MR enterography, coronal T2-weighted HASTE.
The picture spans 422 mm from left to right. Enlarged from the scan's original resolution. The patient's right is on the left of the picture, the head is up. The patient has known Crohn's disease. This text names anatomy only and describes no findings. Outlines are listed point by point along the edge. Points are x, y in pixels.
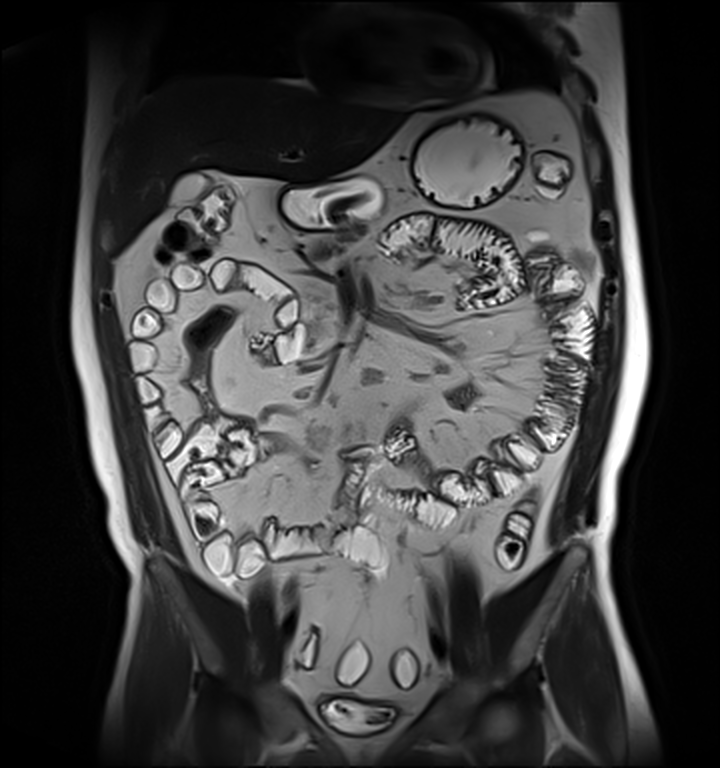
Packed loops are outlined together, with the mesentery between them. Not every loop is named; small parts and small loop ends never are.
{"stomach": "outline 356,172 375,178 385,190 387,205 373,223 331,233 308,233 290,227 278,217 276,196 284,184 333,180; outline 476,110 499,116 519,132 525,144 523,169 515,185 491,205 471,211 436,207 418,193 410,179 412,146 432,124", "small intestine": "outline 416,210 487,220 522,254 547,242 581,272 597,337 577,427 515,493 462,509 447,529 378,511 375,533 395,556 387,577 322,553 220,581 154,449 128,359 144,288 170,267 156,254 255,262 301,302 309,336 301,369 262,367 248,353 246,330 271,330 274,310 247,291 184,291 153,340 151,377 187,430 200,406 182,385 182,330 216,302 239,310 213,354 215,397 252,418 279,406 257,427 285,445 209,488 237,540 270,514 284,526 327,518 344,475 340,452 377,446 396,418 411,422 434,468 465,470 534,411 550,349 534,298 462,311 456,298 474,273 469,263 384,257 378,234, minus the area inside outline 388,462 396,468 411,468 421,487 392,489 376,481 378,472; outline 464,382 471,382 479,395 471,407 460,411 446,403 444,394", "transverse colon": "outline 220,186 235,192 235,205 229,227 217,234 211,253 205,259 196,259 189,251 182,251 177,257 162,259 160,250 172,222 184,208 193,206 204,190; outline 540,148 553,148 567,154 575,166 573,179 565,193 553,201 544,199 536,191 530,171 530,154", "sigmoid colon": "outline 310,624 321,630 321,649 315,667 304,669 298,665 298,656 308,637; outline 352,640 363,640 371,650 371,669 355,687 340,687 334,681 334,666; outline 402,646 411,648 421,662 419,681 409,691 398,689 388,675 388,658; outline 532,486 541,490 541,509 529,555 521,569 506,573 494,561 492,544 506,512"}